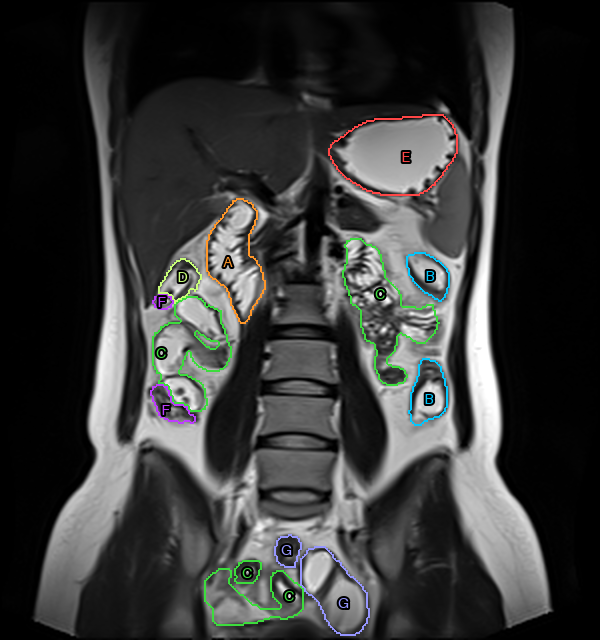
Coronal T2-weighted single-shot (HASTE) MR enterography, with lettered outlines.
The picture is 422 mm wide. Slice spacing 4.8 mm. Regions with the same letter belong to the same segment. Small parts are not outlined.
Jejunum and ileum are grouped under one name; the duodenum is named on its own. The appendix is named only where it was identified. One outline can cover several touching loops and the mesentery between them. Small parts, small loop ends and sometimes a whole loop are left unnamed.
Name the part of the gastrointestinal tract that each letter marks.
A: duodenum
B: descending colon
C: small intestine
D: transverse colon
E: stomach
F: ascending colon
G: sigmoid colon